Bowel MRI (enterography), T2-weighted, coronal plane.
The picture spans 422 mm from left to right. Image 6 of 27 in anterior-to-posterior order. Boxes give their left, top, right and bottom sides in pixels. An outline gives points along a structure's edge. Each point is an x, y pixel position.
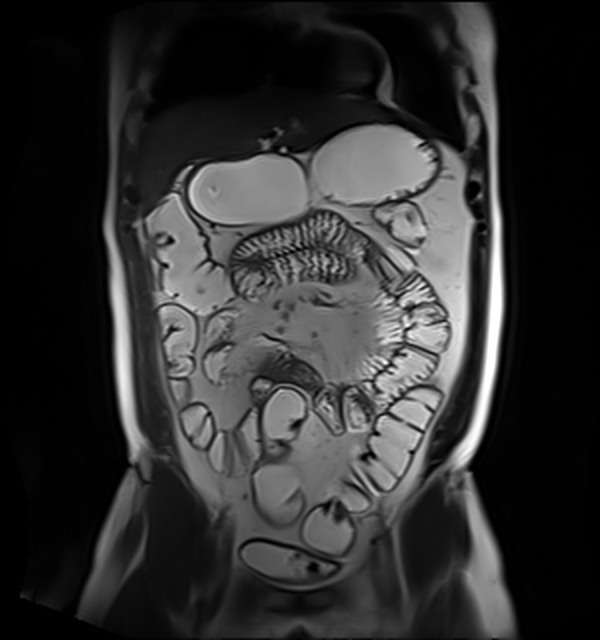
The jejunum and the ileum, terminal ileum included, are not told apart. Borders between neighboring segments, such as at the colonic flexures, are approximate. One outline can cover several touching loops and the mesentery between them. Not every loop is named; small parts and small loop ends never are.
The slice passes through the stomach on both sides of the midline, the small bowel on both sides of the midline, the transverse colon on both sides of the midline, the descending colon on the patient's left and the sigmoid colon on both sides of the midline.
The stomach occupies box left=184, top=120, right=441, bottom=227.
The small bowel is seen at outline (316, 208) (339, 212) (350, 224) (371, 236) (383, 248) (384, 268) (394, 272) (421, 272) (449, 312) (451, 341) (441, 354) (435, 373) (427, 381) (410, 387) (389, 409) (374, 415) (359, 433) (332, 435) (314, 413) (312, 398) (303, 389) (289, 383) (276, 385) (259, 408) (261, 457) (255, 467) (243, 475) (216, 473) (208, 465) (206, 454) (194, 449) (180, 429) (178, 408) (166, 387) (156, 308) (158, 304) (172, 300) (198, 316) (209, 316) (230, 302) (237, 308) (239, 315) (233, 324) (235, 345) (227, 356) (221, 383) (208, 381) (200, 365) (210, 345) (204, 333) (203, 319) (199, 320) (199, 337) (193, 354) (195, 369) (189, 376) (191, 399) (203, 402) (211, 410) (215, 425) (222, 430) (231, 430) (252, 405) (248, 384) (260, 371) (264, 359) (264, 350) (256, 343) (258, 334) (283, 340) (294, 356) (305, 360) (321, 374) (326, 384) (355, 384) (360, 379) (362, 358) (376, 347) (374, 322) (378, 314) (372, 302) (380, 291) (380, 280) (367, 267) (360, 267) (357, 277) (347, 283) (328, 285) (321, 281) (292, 281) (272, 289) (257, 301) (246, 301) (241, 297) (234, 299) (236, 290) (228, 275) (228, 256) (238, 240) (262, 228) (293, 222).
The transverse colon appears in 2 parts: outline (172, 190) (181, 194) (181, 211) (185, 214) (187, 208) (209, 236) (211, 257) (227, 268) (229, 283) (235, 290) (233, 301) (209, 315) (190, 313) (158, 285) (158, 264) (152, 257) (152, 244) (144, 231) (144, 220) (158, 211) (162, 198); box left=372, top=200, right=427, bottom=271.
The descending colon occupies outline (420, 384) (437, 386) (443, 392) (443, 399) (425, 430) (425, 439) (415, 450) (409, 473) (396, 483) (364, 451) (366, 436) (376, 416) (389, 412) (396, 400).
The sigmoid colon lies in 2 separate regions: box left=250, top=386, right=307, bottom=527; outline (356, 448) (361, 448) (382, 472) (389, 474) (397, 487) (389, 493) (376, 495) (367, 511) (351, 514) (357, 535) (347, 555) (332, 557) (312, 551) (300, 539) (302, 518) (310, 508) (340, 491) (342, 478) (350, 473) (348, 462).